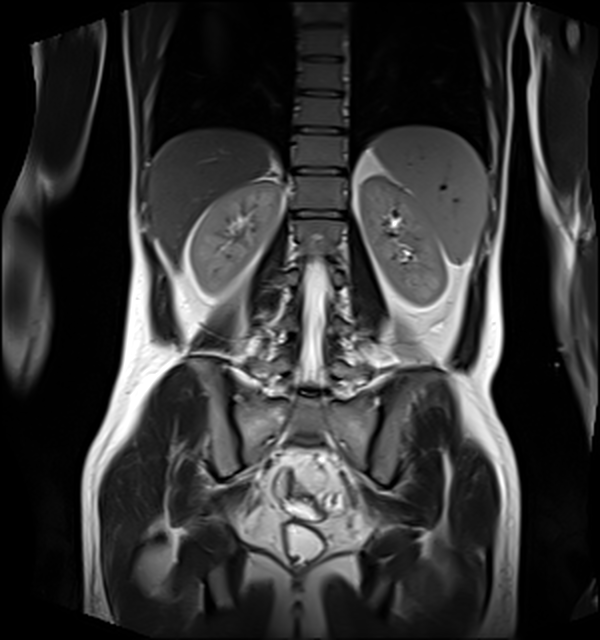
Magnetic resonance enterography at 3 T, coronal T2 HASTE.
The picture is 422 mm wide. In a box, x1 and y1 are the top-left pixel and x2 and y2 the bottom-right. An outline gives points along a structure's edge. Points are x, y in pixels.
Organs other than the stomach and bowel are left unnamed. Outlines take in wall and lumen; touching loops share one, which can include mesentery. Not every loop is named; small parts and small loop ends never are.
{"sigmoid colon": "outline 284,462 295,466 297,481 307,488 307,493 300,491 288,495 287,499 282,497 279,500 280,509 278,502 274,501 274,496 268,491 268,484 274,477 276,468; box x1=314 y1=492 x2=345 y2=513", "rectum": "box x1=280 y1=492 x2=329 y2=573"}